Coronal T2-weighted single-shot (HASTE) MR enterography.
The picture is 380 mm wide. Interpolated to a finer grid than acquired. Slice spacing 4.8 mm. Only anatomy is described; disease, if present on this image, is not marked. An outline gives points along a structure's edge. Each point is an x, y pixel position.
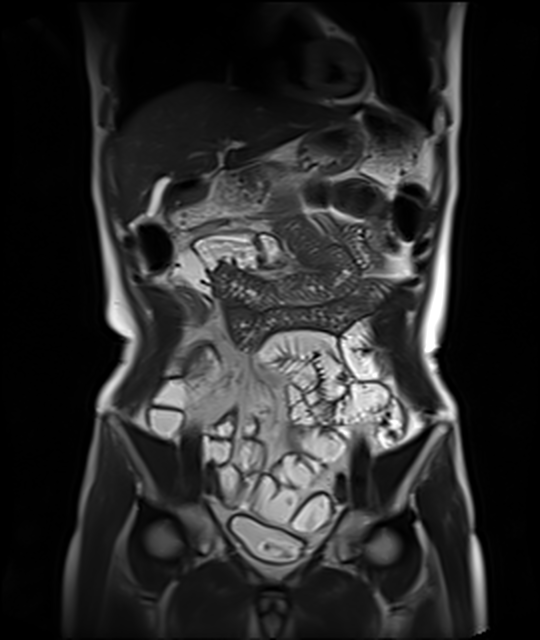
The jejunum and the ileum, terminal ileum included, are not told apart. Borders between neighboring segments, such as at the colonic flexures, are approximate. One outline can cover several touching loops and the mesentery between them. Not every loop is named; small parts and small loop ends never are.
Seen on this image: the stomach on both sides of the midline, the small bowel on both sides of the midline, the ascending colon on the patient's right, the transverse colon on both sides of the midline, the descending colon on the patient's left and the sigmoid colon.
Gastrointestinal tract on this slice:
- Stomach: outline 252,162 277,162 283,166 281,175 269,188 269,207 259,219 234,221 227,225 212,223 193,231 178,231 168,225 162,211 162,192 170,182 186,178 207,180 220,168 235,168; outline 342,124 357,128 363,136 363,149 357,161 349,169 333,175 298,171 296,152 300,142 310,132
- Small bowel: outline 198,340 207,340 217,348 221,358 219,373 211,391 187,400 183,410 185,423 179,435 175,439 160,439 146,425 144,414 148,402 162,382 176,371 176,358; outline 348,176 373,180 387,194 385,219 399,244 399,249 387,256 383,274 391,278 393,289 373,316 373,347 383,366 383,381 393,397 385,407 377,410 377,415 370,415 351,428 343,455 299,492 299,505 287,523 272,525 251,511 224,507 218,499 216,470 202,457 200,436 230,408 237,408 234,452 238,451 242,441 242,426 252,416 259,420 257,437 267,446 270,460 294,447 284,395 288,378 262,365 253,353 240,351 232,343 220,313 220,300 214,297 212,276 222,266 264,278 291,272 296,267 294,256 276,235 276,224 268,219 274,194 278,190 286,194 293,190 299,200 297,213 320,224 359,222 359,219 346,217 337,207 312,211 302,203 302,184 308,178 335,184
- Ascending colon: outline 140,222 155,222 173,240 173,265 165,273 150,271 146,258 140,253 136,233 136,224
- Transverse colon: outline 228,230 271,232 287,246 293,259 279,269 240,271 231,265 218,267 211,274 213,305 205,321 196,323 190,317 186,300 170,287 168,272 174,269 182,250 192,240; outline 320,210 339,210 346,218 359,221 346,221 345,223 324,221 320,223 310,217 314,212; outline 372,106 409,122 419,142 417,161 405,174 403,185 395,191 384,191 373,179 358,175 358,164 366,143 362,118
- Descending colon: outline 392,398 397,398 409,412 409,425 399,439 378,447 372,439 372,430 378,419 378,410 389,406; outline 404,182 417,182 429,196 425,206 423,233 409,243 402,243 398,239 386,219 388,200
- Sigmoid colon: outline 318,490 327,492 335,502 335,513 331,521 315,533 294,531 288,525 288,520 296,508 312,492